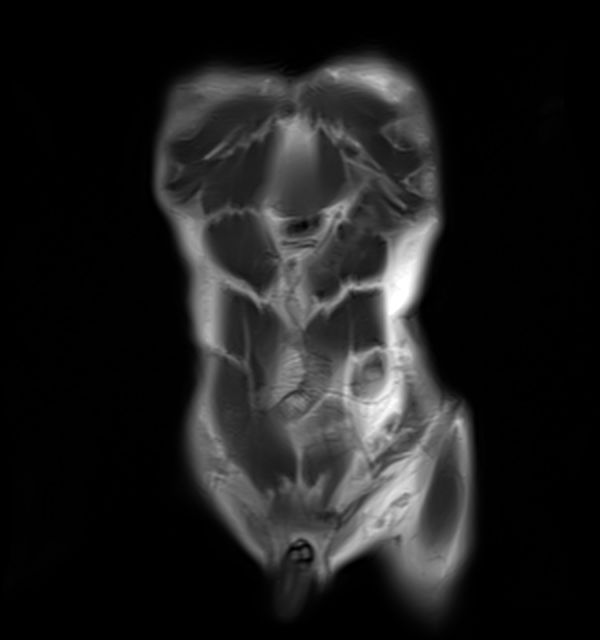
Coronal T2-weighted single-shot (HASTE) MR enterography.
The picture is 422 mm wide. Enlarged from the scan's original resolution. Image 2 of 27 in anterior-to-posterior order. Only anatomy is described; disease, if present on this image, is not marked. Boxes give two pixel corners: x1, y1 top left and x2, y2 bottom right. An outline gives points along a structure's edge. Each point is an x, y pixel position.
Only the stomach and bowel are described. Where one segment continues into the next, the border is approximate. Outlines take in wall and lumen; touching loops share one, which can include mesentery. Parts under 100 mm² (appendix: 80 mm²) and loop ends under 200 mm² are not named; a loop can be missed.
The slice passes through the stomach and the jejunum/ileum.
The stomach lies at box x1=286 y1=216 x2=321 y2=235.
The jejunum/ileum lies in 2 separate regions: box x1=274 y1=354 x2=343 y2=425; box x1=350 y1=356 x2=383 y2=399.